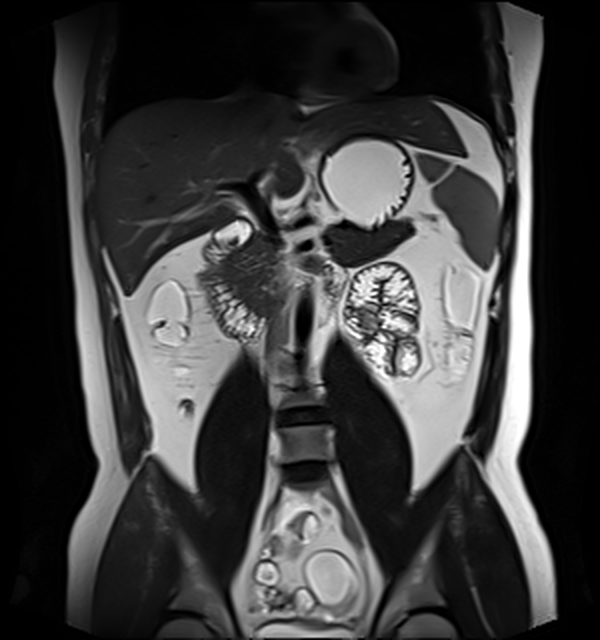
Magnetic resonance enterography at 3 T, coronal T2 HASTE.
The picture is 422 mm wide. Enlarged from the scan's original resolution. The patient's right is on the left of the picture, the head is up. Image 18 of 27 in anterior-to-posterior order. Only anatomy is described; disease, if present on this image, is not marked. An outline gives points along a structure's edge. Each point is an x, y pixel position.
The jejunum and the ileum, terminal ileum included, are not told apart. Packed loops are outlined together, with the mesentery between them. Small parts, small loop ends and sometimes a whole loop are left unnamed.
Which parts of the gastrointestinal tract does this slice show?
This slice shows the stomach, the duodenum, the small intestine (jejunum and ileum) on both sides of the midline, the appendix to the right of the midline, the ascending colon to the right of the midline, the descending colon to the left of the midline and the sigmoid colon.
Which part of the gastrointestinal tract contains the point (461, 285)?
Descending colon.
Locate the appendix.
Outline 182,398 191,398 195,404 195,411 191,417 184,415 178,409 178,402.
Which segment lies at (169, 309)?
Ascending colon.
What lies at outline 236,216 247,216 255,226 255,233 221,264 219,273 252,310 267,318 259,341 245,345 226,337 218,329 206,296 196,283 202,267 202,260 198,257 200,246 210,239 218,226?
Duodenum.